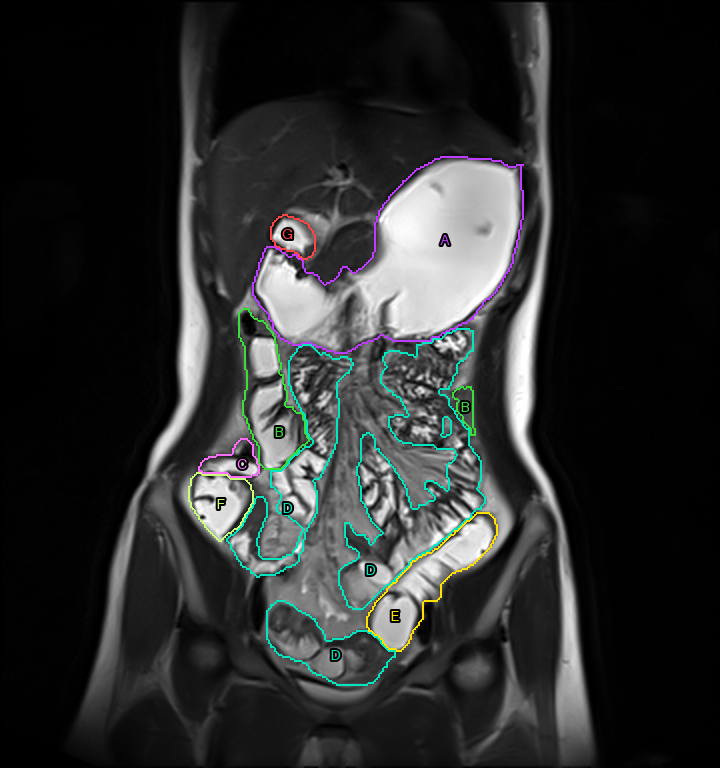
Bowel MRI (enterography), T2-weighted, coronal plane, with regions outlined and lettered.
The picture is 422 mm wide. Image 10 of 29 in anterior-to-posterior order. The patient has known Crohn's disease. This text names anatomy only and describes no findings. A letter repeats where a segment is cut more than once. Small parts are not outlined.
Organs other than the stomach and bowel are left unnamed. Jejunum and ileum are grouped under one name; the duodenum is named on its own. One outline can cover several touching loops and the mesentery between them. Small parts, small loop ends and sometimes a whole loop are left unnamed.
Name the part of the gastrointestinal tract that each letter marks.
A: stomach
B: transverse colon
C: ascending colon
D: small bowel
E: sigmoid colon
F: cecum
G: duodenum